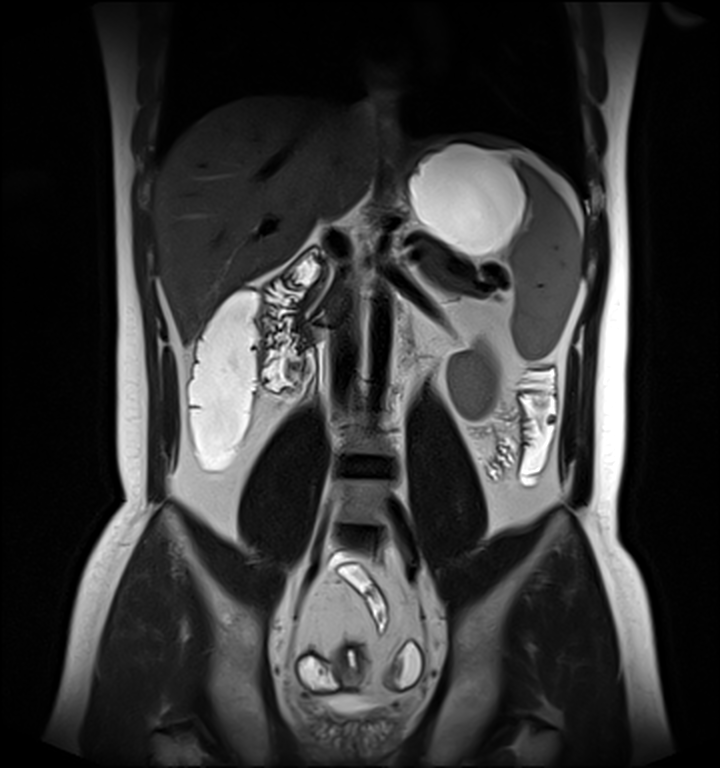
Coronal T2-weighted single-shot (HASTE) MR enterography.
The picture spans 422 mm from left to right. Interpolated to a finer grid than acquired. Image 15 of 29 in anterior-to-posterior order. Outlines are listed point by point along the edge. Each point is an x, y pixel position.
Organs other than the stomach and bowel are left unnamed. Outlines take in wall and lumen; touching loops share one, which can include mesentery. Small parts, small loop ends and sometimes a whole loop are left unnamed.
{"stomach": "outline 452,140 505,146 521,162 521,175 529,192 527,215 511,243 497,253 468,259 450,251 422,229 406,203 406,178 414,164 428,150", "duodenum": "outline 310,244 323,250 325,273 299,308 301,349 323,340 325,355 317,385 303,401 288,403 260,383 260,290 266,280 283,272", "small intestine": "outline 344,640 359,640 369,648 371,671 367,683 355,693 308,693 294,675 298,656 308,648 329,656; outline 504,410 513,410 517,414 511,426 511,433 517,440 517,457 499,481 492,481 484,464 494,451 494,440 482,430 490,424 497,424", "ascending colon": "outline 242,286 259,292 255,314 259,387 251,427 233,463 223,473 212,475 194,457 186,423 186,382 198,334 218,304", "descending colon": "outline 546,362 553,362 559,370 559,415 549,461 537,485 526,489 516,479 520,441 516,384 526,366", "sigmoid colon": "outline 334,554 348,562 361,562 373,574 387,602 387,625 383,633 376,631 360,594 330,567 330,558; outline 408,638 413,638 423,650 423,675 409,691 394,693 384,687 384,674 396,650"}